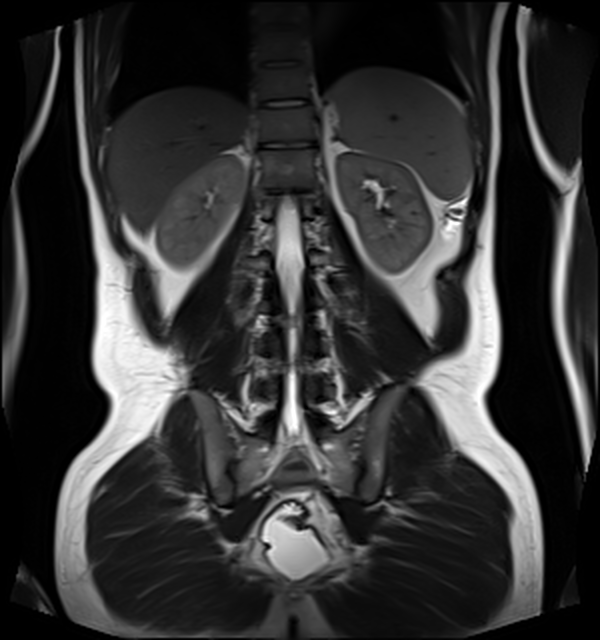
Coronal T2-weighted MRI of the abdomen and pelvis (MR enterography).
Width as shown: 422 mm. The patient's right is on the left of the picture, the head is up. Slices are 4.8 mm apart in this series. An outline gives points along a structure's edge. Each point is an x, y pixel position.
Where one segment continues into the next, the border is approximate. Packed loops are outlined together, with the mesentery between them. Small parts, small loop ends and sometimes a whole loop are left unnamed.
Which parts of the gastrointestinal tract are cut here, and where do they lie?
The descending colon is seen at outline (460, 196) (467, 200) (467, 215) (459, 231) (449, 239) (444, 239) (440, 235) (442, 210).
The sigmoid colon lies at outline (288, 498) (295, 498) (305, 504) (307, 509) (301, 517) (290, 517) (284, 513) (282, 504).
Rectum: outline (282, 500) (285, 501) (281, 509) (290, 518) (301, 518) (309, 510) (305, 521) (317, 528) (331, 554) (331, 561) (325, 569) (297, 583) (284, 579) (266, 563) (258, 539) (262, 518).